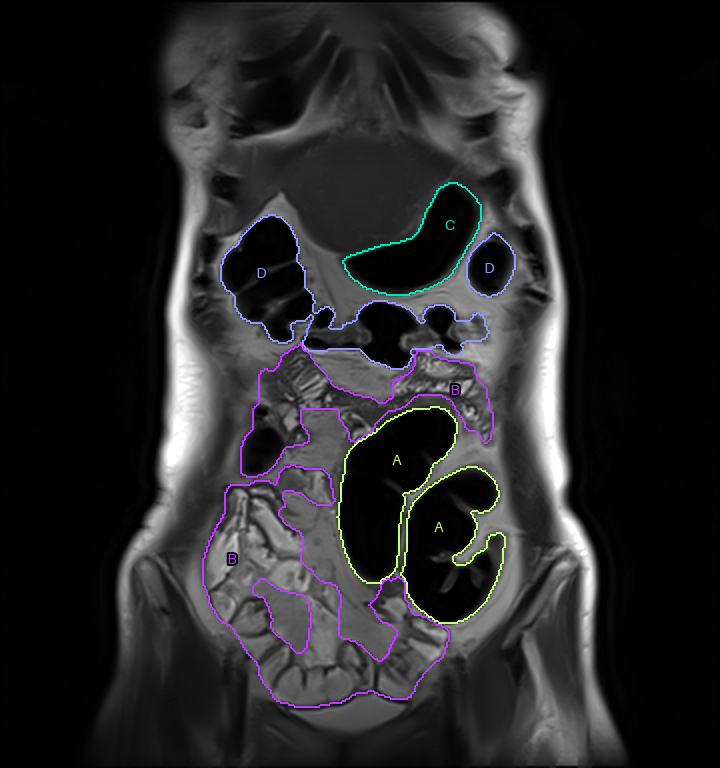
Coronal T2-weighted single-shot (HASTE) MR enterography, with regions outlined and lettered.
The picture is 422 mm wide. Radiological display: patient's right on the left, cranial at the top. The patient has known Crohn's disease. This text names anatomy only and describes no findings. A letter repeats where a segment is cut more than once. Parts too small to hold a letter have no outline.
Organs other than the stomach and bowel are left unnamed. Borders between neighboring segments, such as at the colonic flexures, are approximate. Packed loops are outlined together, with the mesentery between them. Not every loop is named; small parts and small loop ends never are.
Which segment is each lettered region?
A: sigmoid colon
B: small intestine
C: stomach
D: transverse colon